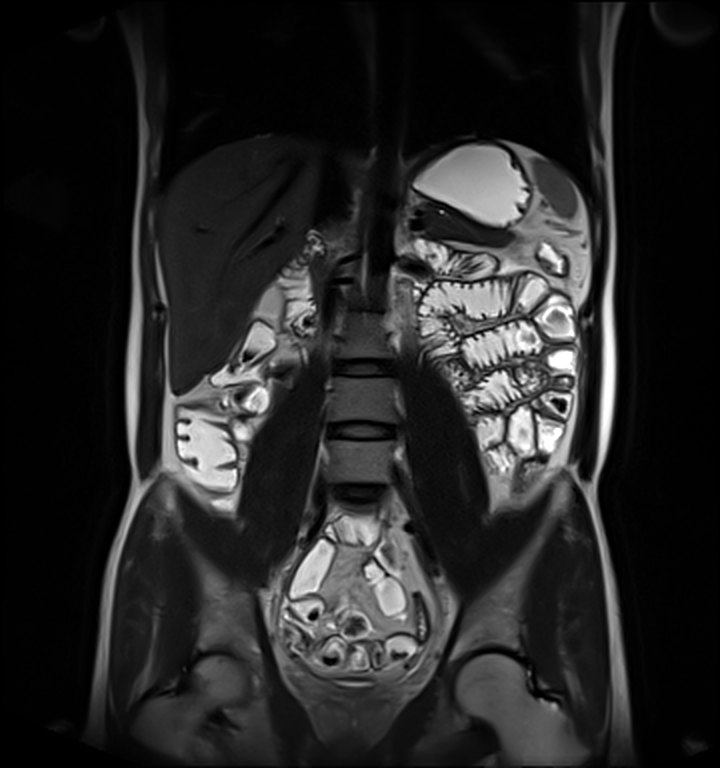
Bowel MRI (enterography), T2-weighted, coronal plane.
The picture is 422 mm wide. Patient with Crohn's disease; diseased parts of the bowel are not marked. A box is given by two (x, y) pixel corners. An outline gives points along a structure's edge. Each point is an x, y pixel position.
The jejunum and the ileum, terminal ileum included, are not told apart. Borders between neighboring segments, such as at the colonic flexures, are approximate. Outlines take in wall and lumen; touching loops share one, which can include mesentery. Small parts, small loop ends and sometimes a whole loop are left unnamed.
Seen on this image: the stomach on the patient's left, the duodenum on both sides of the midline, the small intestine on both sides of the midline, the ascending colon on the patient's right, the transverse colon on the patient's left, the descending colon on the patient's left and the sigmoid colon on the patient's left.
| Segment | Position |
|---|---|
| stomach | box (410, 140)-(531, 229) |
| duodenum | box (274, 230)-(325, 343); outline (416, 234) (451, 242) (459, 250) (457, 267) (449, 275) (434, 281) (421, 299) (414, 299) (412, 295) (414, 280) (427, 278) (430, 270) (412, 253) (410, 242) |
| small intestine | outline (262, 382) (271, 394) (271, 403) (267, 411) (255, 420) (251, 437) (247, 441) (238, 441) (232, 433) (232, 418) (218, 405) (218, 400) (234, 388); outline (342, 514) (373, 516) (379, 522) (399, 568) (397, 579) (407, 596) (407, 617) (386, 617) (378, 609) (372, 588) (362, 575) (362, 564) (370, 555) (370, 548) (363, 545) (337, 546) (319, 595) (330, 608) (347, 602) (363, 610) (373, 622) (376, 638) (394, 632) (413, 634) (421, 653) (407, 663) (352, 673) (341, 665) (292, 657) (284, 645) (278, 631) (278, 606) (290, 574) (320, 537) (324, 526); outline (460, 250) (493, 254) (498, 276) (522, 270) (543, 276) (552, 288) (571, 298) (575, 310) (577, 385) (565, 433) (553, 453) (536, 451) (505, 475) (490, 467) (458, 396) (422, 353) (416, 302) (434, 282) (458, 267), not counting the area inside outline (464, 322) (471, 322) (472, 324) (491, 322) (491, 325) (488, 325) (487, 327) (480, 327) (479, 329) (472, 329) (471, 331) (464, 331) (462, 329) (462, 324) |
| ascending colon | box (174, 400)-(239, 513); outline (256, 318) (275, 330) (277, 340) (275, 349) (265, 358) (265, 379) (225, 389) (210, 385) (210, 374) (238, 349) |
| transverse colon | box (496, 258)-(521, 275) |
| descending colon | outline (538, 452) (549, 456) (547, 463) (535, 474) (527, 489) (516, 493) (512, 489) (512, 480) (518, 464); box (536, 248)-(569, 277) |
| sigmoid colon | box (412, 592)-(431, 645) |